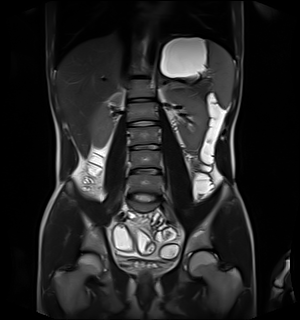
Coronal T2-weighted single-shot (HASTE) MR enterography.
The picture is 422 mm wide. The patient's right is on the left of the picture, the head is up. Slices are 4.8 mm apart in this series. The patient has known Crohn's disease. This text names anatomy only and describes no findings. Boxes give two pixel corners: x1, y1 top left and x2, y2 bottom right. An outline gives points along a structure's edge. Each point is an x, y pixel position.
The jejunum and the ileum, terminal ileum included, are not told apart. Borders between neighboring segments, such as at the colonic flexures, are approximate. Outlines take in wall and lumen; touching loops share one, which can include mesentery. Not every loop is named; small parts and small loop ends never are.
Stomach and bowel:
- Stomach: box x1=158 y1=36 x2=208 y2=80
- Small intestine (jejunum and ileum): outline 156,211 159,211 164,217 165,221 176,230 177,235 174,239 169,241 157,241 153,237 150,219 147,218 145,214 151,214; outline 182,145 183,145 190,151 196,151 197,152 196,154 197,161 193,163 192,168 183,153
- Cecum: box x1=81 y1=174 x2=94 y2=190
- Ascending colon: box x1=87 y1=147 x2=107 y2=177
- Descending colon: outline 211,91 215,93 219,104 226,111 226,113 214,145 213,167 209,173 214,185 213,189 205,198 197,200 192,191 192,172 194,163 198,161 198,150 202,144 208,127 209,117 205,103 205,96
- Sigmoid colon: box x1=111 y1=223 x2=156 y2=256; box x1=158 y1=243 x2=180 y2=260
- Rectum: box x1=139 y1=272 x2=151 y2=283